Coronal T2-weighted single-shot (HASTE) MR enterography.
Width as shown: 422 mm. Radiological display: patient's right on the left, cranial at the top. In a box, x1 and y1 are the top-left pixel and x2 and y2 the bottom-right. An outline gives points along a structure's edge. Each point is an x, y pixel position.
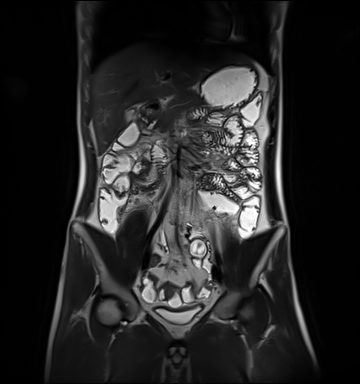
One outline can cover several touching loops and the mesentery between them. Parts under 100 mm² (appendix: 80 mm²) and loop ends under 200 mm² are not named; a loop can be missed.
Stomach and bowel:
- Stomach: box x1=136 y1=105 x2=160 y2=130; box x1=199 y1=64 x2=259 y2=109
- Duodenum: outline 198,107 202,107 205,110 205,115 195,121 189,119 189,112
- Small intestine: outline 158,140 161,141 167,149 169,161 166,166 160,170 154,166 150,169 144,183 151,185 153,192 151,193 147,191 135,195 129,195 131,191 131,180 129,174 134,164 146,152 151,151 154,147 152,144; outline 146,271 157,277 158,286 169,281 182,287 187,281 192,281 197,289 210,274 213,278 210,296 206,299 197,299 179,308 171,308 163,301 147,303 140,295 141,277; box x1=149 y1=253 x2=161 y2=267; box x1=159 y1=231 x2=168 y2=252; outline 193,239 205,241 206,244 207,249 201,258 200,268 197,268 191,261 191,255 189,252 189,244 191,242 189,241; outline 203,107 208,110 223,110 229,114 238,113 242,125 245,128 252,127 257,132 259,140 258,167 262,177 262,184 256,193 242,202 241,207 237,202 218,190 199,190 197,188 196,181 203,173 224,172 221,166 226,158 221,153 206,153 204,148 194,141 199,132 209,128 203,119 199,120 207,113
- Cecum: box x1=97 y1=207 x2=120 y2=233
- Ascending colon: outline 123,174 128,175 130,180 130,191 126,204 115,209 98,206 99,188 104,184 111,185 117,177; outline 132,120 136,121 141,130 141,135 138,142 121,151 115,152 110,161 101,165 103,155
- Transverse colon: outline 145,141 153,145 152,149 146,151 142,156 139,156 129,172 119,174 111,184 105,183 100,175 100,167 110,162 115,153; outline 259,91 262,92 262,105 259,118 252,126 245,127 241,120 239,109
- Descending colon: outline 254,195 260,197 257,223 238,223 238,216 241,212 240,207 241,210 243,202
- Sigmoid colon: outline 188,224 195,226 196,228 202,234 202,235 187,240 188,231 189,230 189,225; outline 200,190 220,192 239,205 239,211 232,216 217,216 212,210 203,206 198,195; outline 206,240 208,241 209,243 209,246 208,247 208,249 210,252 209,258 212,264 211,270 209,274 204,269 201,268 202,258 205,252 208,249; box x1=237 y1=224 x2=257 y2=239